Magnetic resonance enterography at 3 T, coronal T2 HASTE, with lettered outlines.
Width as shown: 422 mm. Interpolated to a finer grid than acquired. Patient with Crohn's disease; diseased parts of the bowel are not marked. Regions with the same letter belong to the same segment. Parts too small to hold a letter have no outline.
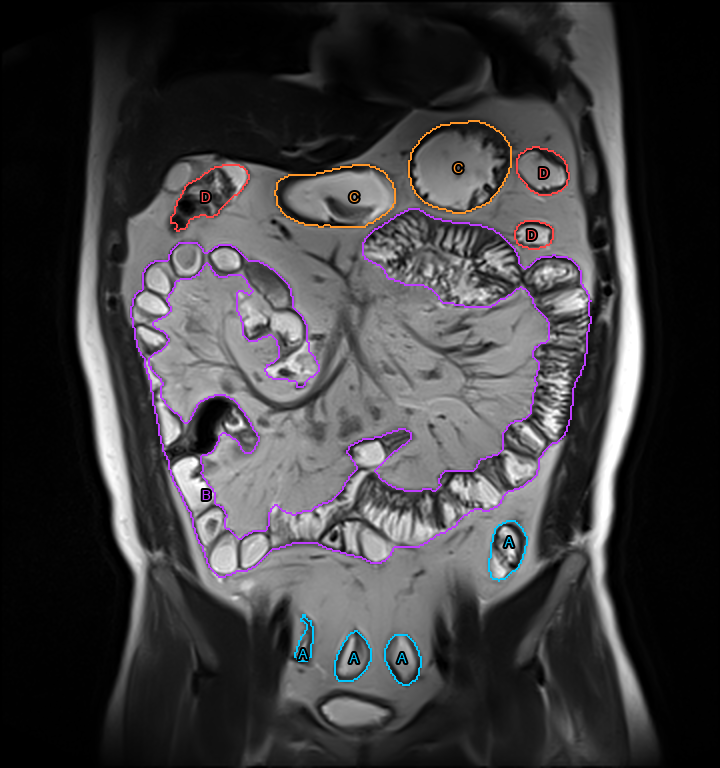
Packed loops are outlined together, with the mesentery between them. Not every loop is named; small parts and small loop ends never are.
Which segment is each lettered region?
A: sigmoid colon
B: small bowel
C: stomach
D: transverse colon